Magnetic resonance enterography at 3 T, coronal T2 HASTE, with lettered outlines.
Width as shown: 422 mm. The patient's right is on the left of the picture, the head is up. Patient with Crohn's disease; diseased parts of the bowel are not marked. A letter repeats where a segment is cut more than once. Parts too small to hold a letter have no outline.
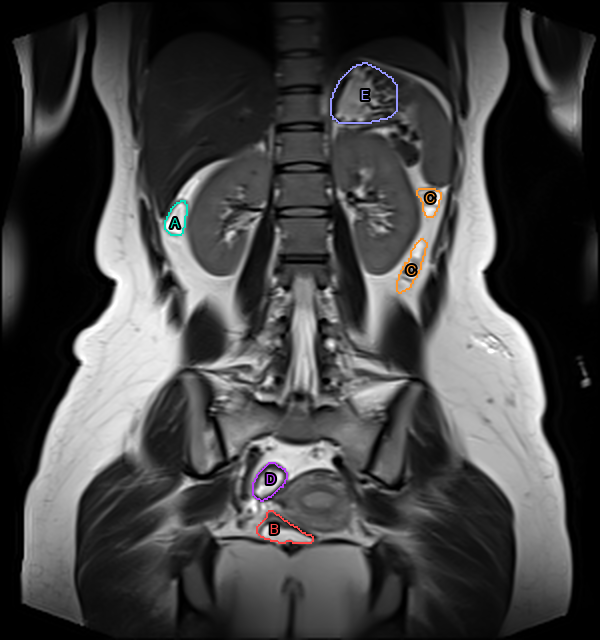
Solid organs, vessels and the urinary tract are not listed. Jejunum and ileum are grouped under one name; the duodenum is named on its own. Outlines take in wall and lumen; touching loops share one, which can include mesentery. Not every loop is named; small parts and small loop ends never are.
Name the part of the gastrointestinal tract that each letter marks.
A: ascending colon
B: rectum
C: descending colon
D: sigmoid colon
E: stomach